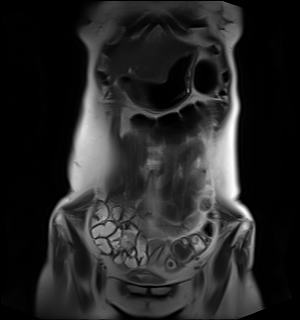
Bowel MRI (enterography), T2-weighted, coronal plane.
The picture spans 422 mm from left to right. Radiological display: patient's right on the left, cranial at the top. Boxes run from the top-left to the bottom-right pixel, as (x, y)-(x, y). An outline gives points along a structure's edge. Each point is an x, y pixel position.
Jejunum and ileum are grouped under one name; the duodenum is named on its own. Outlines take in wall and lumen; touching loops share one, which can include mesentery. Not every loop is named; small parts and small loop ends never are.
The stomach is seen at outline (194, 49) (197, 52) (197, 55) (194, 60) (194, 67) (191, 76) (190, 93) (185, 100) (171, 109) (162, 111) (143, 109) (139, 107) (118, 85) (119, 77) (122, 74) (136, 75) (140, 78) (153, 81) (158, 81) (163, 77) (165, 78) (172, 63).
The small intestine lies in 2 separate regions: box (89, 198)-(170, 269); box (200, 199)-(210, 210).
The transverse colon appears in 2 parts: outline (196, 101) (201, 101) (207, 105) (208, 114) (194, 133) (185, 136) (179, 141) (155, 142) (146, 131) (131, 122) (131, 118) (135, 114) (143, 114) (148, 117) (157, 118) (171, 112) (177, 112) (185, 105) (194, 103); box (193, 60)-(217, 94).
The sigmoid colon is seen at outline (207, 221) (213, 224) (214, 231) (206, 249) (200, 254) (195, 255) (177, 270) (166, 270) (165, 262) (168, 256) (172, 254) (172, 244) (182, 237) (187, 237) (194, 233) (200, 234) (202, 232) (201, 229).